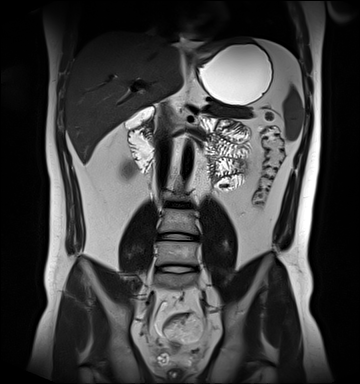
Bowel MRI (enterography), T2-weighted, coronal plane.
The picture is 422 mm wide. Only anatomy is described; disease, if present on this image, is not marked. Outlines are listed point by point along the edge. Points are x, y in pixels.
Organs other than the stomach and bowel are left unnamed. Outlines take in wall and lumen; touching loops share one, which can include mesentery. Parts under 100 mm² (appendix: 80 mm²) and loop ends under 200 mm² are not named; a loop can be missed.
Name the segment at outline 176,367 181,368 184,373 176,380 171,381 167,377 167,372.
Rectum.
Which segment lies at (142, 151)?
Duodenum.
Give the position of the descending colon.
Outline 259,124 261,126 268,124 279,127 280,136 284,140 286,154 286,157 272,182 272,187 264,206 261,208 255,207 251,202 251,195 261,175 261,162 264,158 264,149 261,146 258,136.
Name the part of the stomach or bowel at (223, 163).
Small intestine (jejunum and ileum).
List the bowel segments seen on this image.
This slice shows the stomach on the patient's left, the duodenum on both sides of the midline, the small intestine (jejunum and ileum) on the patient's left, the descending colon on the patient's left, the sigmoid colon and the rectum.